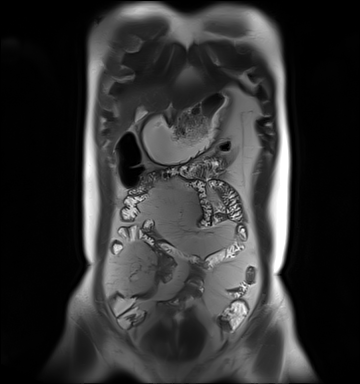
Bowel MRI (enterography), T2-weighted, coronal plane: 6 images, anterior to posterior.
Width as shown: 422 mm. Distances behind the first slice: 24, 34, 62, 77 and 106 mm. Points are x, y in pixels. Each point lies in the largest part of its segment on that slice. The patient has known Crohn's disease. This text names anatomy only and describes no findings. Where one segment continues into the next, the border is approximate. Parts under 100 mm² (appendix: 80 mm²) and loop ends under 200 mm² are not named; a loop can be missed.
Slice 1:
Stomach (189, 132), jejunum/ileum (116, 248), transverse colon (214, 166).
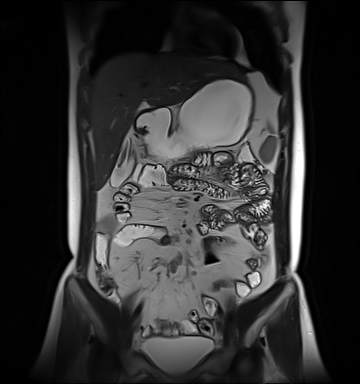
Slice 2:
Stomach (219, 114), jejunum/ileum (265, 205), cecum (104, 283), ascending colon (106, 229), transverse colon (145, 176), descending colon (250, 157), sigmoid colon (210, 258).
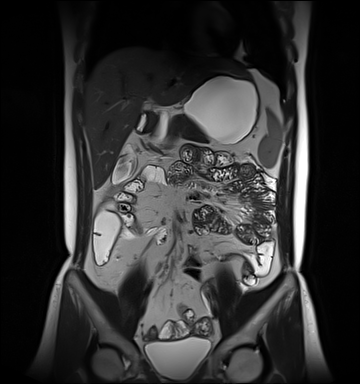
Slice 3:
Stomach (227, 108), duodenum (146, 120), jejunum/ileum (272, 196), ascending colon (107, 225), transverse colon (151, 173), descending colon (265, 250), sigmoid colon (261, 271).
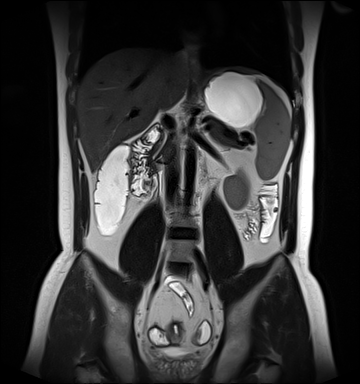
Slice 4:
Stomach (236, 99), duodenum (144, 186), jejunum/ileum (154, 333), ascending colon (111, 194), descending colon (269, 195), sigmoid colon (178, 287).
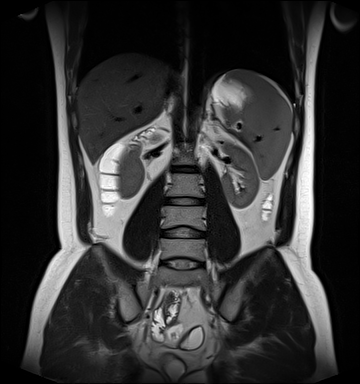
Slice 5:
Stomach (226, 91), duodenum (150, 134), jejunum/ileum (158, 317), ascending colon (108, 166), descending colon (267, 204), sigmoid colon (197, 332), rectum (173, 366).
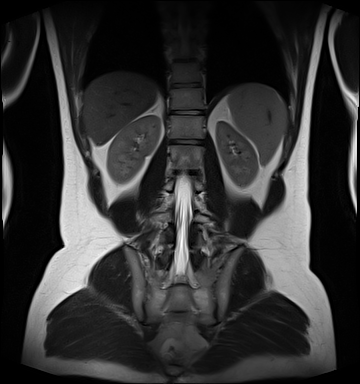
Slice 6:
Rectum (169, 346).
Summary: stomach (slices 1, 2, 3, 4 and 5); duodenum (slices 3, 4 and 5); jejunum/ileum (slices 1, 2, 3, 4 and 5); cecum (slice 2); ascending colon (slices 2, 3, 4 and 5); transverse colon (slices 1, 2 and 3); descending colon (slices 2, 3, 4 and 5); sigmoid colon (slices 2, 3, 4 and 5); rectum (slices 5 and 6).